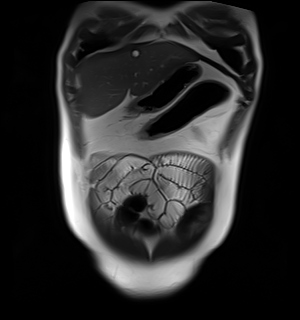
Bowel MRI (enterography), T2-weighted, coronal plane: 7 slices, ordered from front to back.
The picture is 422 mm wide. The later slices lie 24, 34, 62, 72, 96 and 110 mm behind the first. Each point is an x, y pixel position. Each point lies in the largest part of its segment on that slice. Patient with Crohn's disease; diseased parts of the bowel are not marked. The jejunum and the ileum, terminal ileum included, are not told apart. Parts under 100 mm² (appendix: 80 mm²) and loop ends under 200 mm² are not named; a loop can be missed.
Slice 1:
Stomach (167, 90), small intestine (jejunum and ileum) (178, 205), transverse colon (206, 95), sigmoid colon (127, 215).
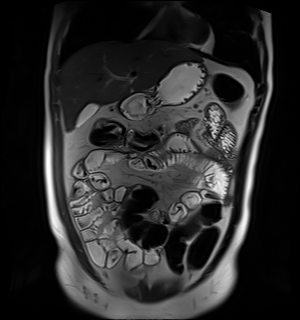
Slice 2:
Stomach (183, 81), small intestine (jejunum and ileum) (220, 186), transverse colon (105, 133), sigmoid colon (139, 200).
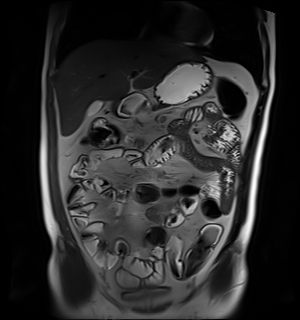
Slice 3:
Stomach (187, 81), small intestine (jejunum and ileum) (231, 135), transverse colon (101, 134), descending colon (234, 110), sigmoid colon (182, 268).
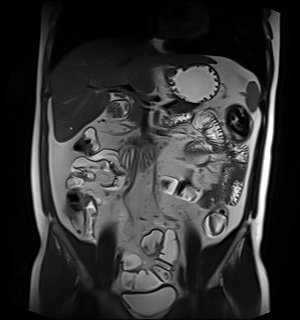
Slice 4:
Stomach (195, 83), duodenum (132, 159), small intestine (jejunum and ileum) (236, 190), cecum (75, 200), ascending colon (90, 148), transverse colon (90, 133), descending colon (238, 121), sigmoid colon (187, 191).
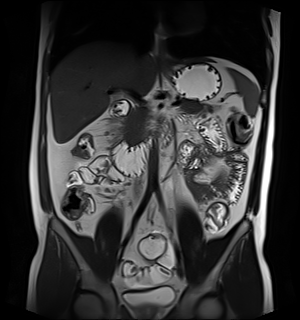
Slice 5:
Stomach (200, 82), duodenum (132, 160), small intestine (jejunum and ileum) (232, 195), appendix (78, 226), cecum (72, 206), ascending colon (85, 149), descending colon (240, 127), sigmoid colon (152, 247).
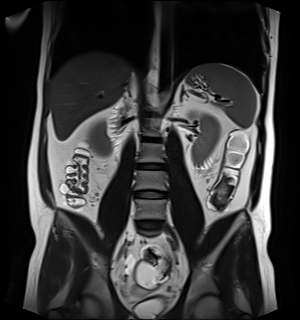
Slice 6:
Stomach (198, 85), duodenum (116, 135), cecum (75, 202), ascending colon (77, 172), descending colon (237, 145), sigmoid colon (159, 256), rectum (147, 276).
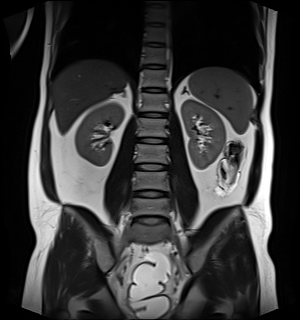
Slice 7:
Descending colon (229, 170), sigmoid colon (159, 260), rectum (145, 296).
Course from stomach to rectum: stomach on slices 1, 2, 3, 4, 5 and 6; duodenum on slices 4, 5 and 6; small intestine (jejunum and ileum) on slices 1, 2, 3, 4 and 5; appendix on slice 5; cecum on slices 4, 5 and 6; ascending colon on slices 4, 5 and 6; transverse colon on slices 1, 2, 3 and 4; descending colon on slices 3, 4, 5, 6 and 7; sigmoid colon on slices 1, 2, 3, 4, 5, 6 and 7; rectum on slices 6 and 7.